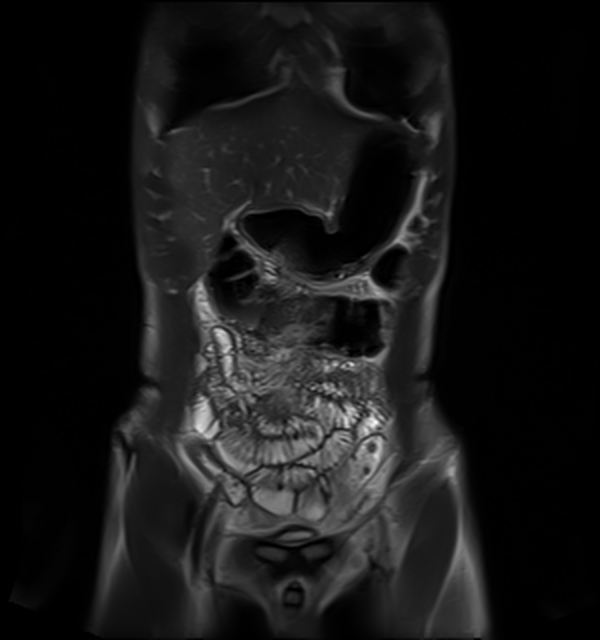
Coronal T2-weighted single-shot (HASTE) MR enterography.
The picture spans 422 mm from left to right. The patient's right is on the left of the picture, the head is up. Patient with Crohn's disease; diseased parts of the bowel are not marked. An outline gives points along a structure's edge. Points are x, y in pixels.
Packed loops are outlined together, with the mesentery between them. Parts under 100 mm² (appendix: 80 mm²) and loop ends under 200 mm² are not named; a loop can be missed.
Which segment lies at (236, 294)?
Transverse colon.
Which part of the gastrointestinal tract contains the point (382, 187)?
Stomach.
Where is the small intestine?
Outline 216,324 238,332 263,334 267,336 267,343 276,350 292,344 317,346 318,356 345,356 377,366 391,415 379,431 364,435 331,474 333,493 323,517 310,521 294,513 274,519 265,527 256,525 250,517 250,508 232,507 224,499 218,484 204,475 188,455 188,442 198,437 190,425 190,402 196,380 204,367 200,350 210,339 210,328, minus the area inside outline 268,358 280,362 301,360 287,378 287,383 297,396 295,411 288,411 286,394 281,389 268,389 274,379 266,367; outline 264,258 275,258 281,266 282,276 291,276 300,286 313,288 315,295 310,297 305,293 296,293 286,297 277,283 266,283 260,275 260,262.
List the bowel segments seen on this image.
Seen on this image: the stomach on both sides of the midline, the small intestine on both sides of the midline, the transverse colon on both sides of the midline and the sigmoid colon to the left of the midline.